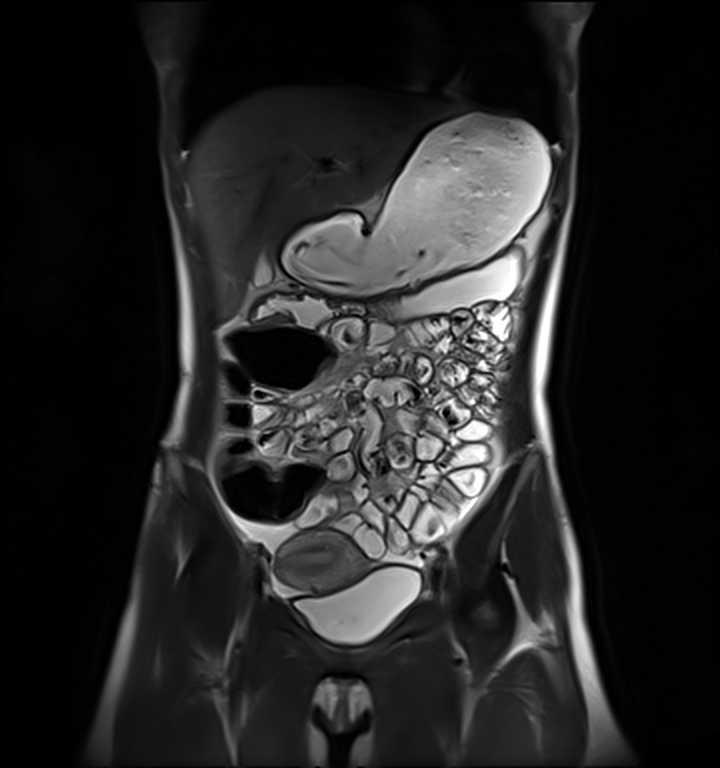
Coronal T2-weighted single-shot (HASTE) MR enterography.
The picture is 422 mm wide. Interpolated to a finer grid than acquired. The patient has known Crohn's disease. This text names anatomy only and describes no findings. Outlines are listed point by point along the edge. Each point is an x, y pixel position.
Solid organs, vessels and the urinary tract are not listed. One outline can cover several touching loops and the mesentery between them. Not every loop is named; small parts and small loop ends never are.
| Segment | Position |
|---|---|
| stomach | outline (478, 108) (531, 120) (551, 140) (555, 154) (555, 171) (545, 203) (523, 235) (509, 247) (481, 265) (375, 297) (354, 297) (335, 289) (300, 285) (280, 271) (276, 250) (296, 224) (336, 208) (359, 210) (371, 222) (418, 136) (442, 118) |
| small intestine (jejunum and ileum) | outline (506, 302) (513, 308) (513, 331) (507, 342) (509, 361) (499, 374) (501, 399) (489, 438) (489, 481) (469, 513) (441, 539) (421, 547) (416, 545) (401, 555) (388, 553) (379, 561) (360, 553) (337, 531) (298, 525) (294, 520) (312, 505) (326, 474) (317, 463) (258, 453) (256, 434) (250, 427) (254, 421) (250, 392) (256, 384) (278, 394) (299, 394) (363, 370) (368, 358) (361, 345) (340, 351) (326, 335) (328, 326) (340, 314) (403, 324) (420, 316) (449, 316) (480, 304), minus the area inside outline (396, 338) (401, 338) (405, 345) (403, 347) (396, 347) (394, 345) (394, 342) (396, 341) and outline (386, 414) (391, 414) (391, 431) (389, 433) (386, 433) |
| transverse colon | outline (512, 244) (521, 246) (525, 252) (525, 273) (517, 291) (507, 301) (486, 301) (471, 309) (420, 315) (403, 323) (366, 319) (359, 313) (340, 313) (327, 326) (325, 335) (263, 321) (246, 321) (254, 298) (270, 290) (319, 290) (336, 300) (381, 300) (384, 296) (403, 296) (426, 280) (481, 266) |
| sigmoid colon | outline (234, 438) (247, 438) (253, 444) (248, 460) (271, 462) (278, 470) (288, 462) (301, 460) (323, 470) (323, 485) (297, 519) (242, 519) (226, 503) (226, 496) (216, 483) (214, 462) (222, 446); outline (250, 326) (283, 326) (315, 334) (322, 340) (327, 336) (341, 353) (329, 367) (306, 381) (299, 393) (278, 393) (250, 381) (253, 421) (245, 431) (230, 433) (220, 421) (220, 412) (228, 403) (228, 388) (218, 364) (234, 361) (224, 338) |